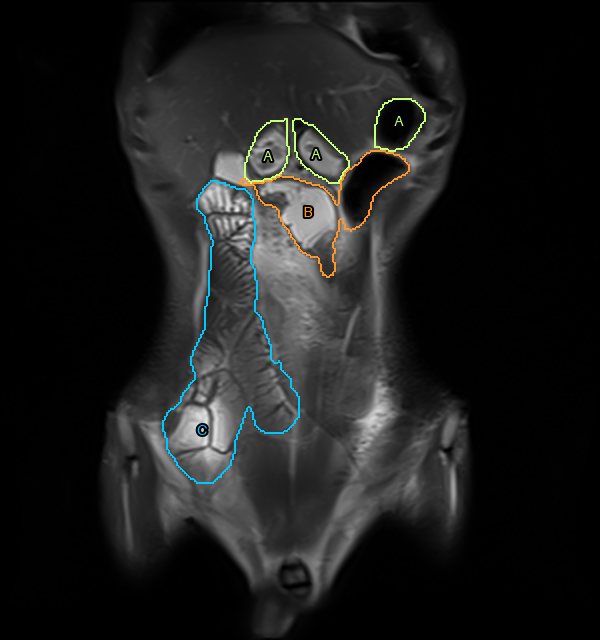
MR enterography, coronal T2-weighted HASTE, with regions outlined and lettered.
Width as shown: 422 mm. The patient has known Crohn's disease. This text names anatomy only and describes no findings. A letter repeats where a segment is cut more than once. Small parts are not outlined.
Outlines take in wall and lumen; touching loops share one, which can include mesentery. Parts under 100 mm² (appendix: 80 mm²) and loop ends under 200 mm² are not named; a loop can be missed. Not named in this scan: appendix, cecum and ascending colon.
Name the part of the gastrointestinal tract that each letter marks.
A: stomach
B: transverse colon
C: small bowel